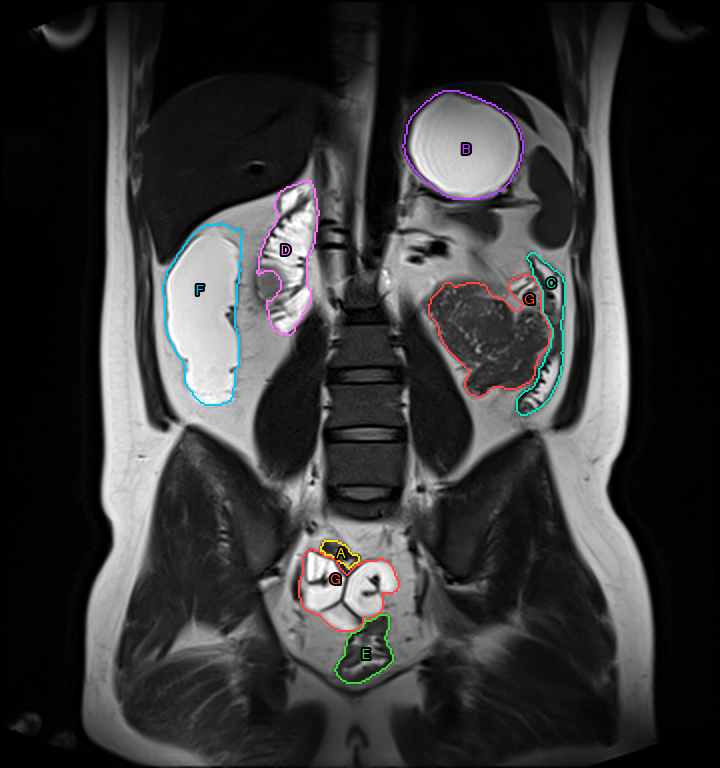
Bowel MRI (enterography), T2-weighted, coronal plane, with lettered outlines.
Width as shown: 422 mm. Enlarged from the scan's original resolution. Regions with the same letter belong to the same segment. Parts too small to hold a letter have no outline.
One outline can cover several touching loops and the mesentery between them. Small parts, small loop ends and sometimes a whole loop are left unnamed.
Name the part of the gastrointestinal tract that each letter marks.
A: sigmoid colon
B: stomach
C: descending colon
D: duodenum
E: rectum
F: ascending colon
G: small intestine